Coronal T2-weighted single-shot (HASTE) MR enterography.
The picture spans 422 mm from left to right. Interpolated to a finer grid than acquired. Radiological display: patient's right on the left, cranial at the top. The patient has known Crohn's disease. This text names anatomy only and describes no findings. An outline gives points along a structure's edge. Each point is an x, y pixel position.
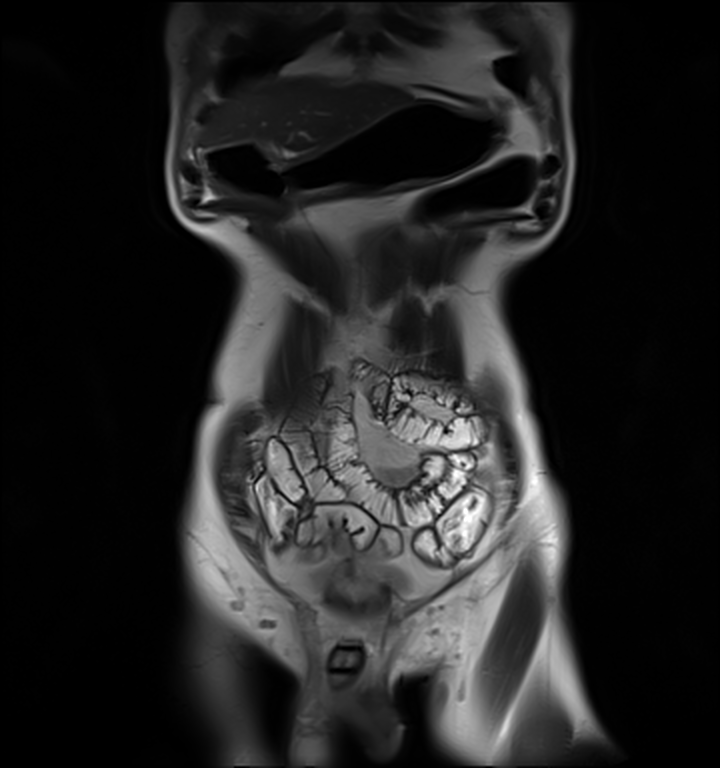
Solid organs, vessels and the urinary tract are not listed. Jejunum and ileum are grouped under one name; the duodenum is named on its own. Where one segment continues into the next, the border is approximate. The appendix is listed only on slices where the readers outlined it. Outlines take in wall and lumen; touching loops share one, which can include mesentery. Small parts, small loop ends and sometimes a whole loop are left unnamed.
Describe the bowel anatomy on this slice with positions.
Stomach: outline 418,98 481,104 505,114 509,120 505,143 487,161 455,177 391,195 322,199 296,207 281,219 249,201 226,199 210,191 198,165 204,148 248,140 259,142 272,160 299,158 339,142 386,112.
The small bowel occupies outline 412,354 451,354 455,358 457,371 445,377 453,380 473,402 485,428 479,459 471,474 473,485 468,485 429,525 415,531 404,529 403,549 393,557 373,549 356,551 341,533 327,542 319,557 295,545 274,545 248,487 252,442 263,442 277,434 302,399 304,386 331,368 335,379 327,401 351,400 361,461 374,476 380,470 390,474 403,472 420,450 398,441 372,417 366,399 368,382 354,375 350,366 363,360 378,370 393,372 390,362 394,358 409,358, not counting the area inside outline 420,378 431,378 435,380 435,383 429,387 424,387 420,383 and outline 422,394 436,406 449,410 451,415 447,419 438,419 420,411 414,405 414,400.
The transverse colon is seen at outline 514,152 531,154 551,170 521,207 464,213 447,227 432,227 425,237 406,239 403,245 387,251 368,251 358,245 358,236 370,228 401,224 414,198 426,190 457,182.
The sigmoid colon occupies outline 468,486 479,486 491,496 489,525 473,551 457,565 432,569 412,549 414,532 429,526.